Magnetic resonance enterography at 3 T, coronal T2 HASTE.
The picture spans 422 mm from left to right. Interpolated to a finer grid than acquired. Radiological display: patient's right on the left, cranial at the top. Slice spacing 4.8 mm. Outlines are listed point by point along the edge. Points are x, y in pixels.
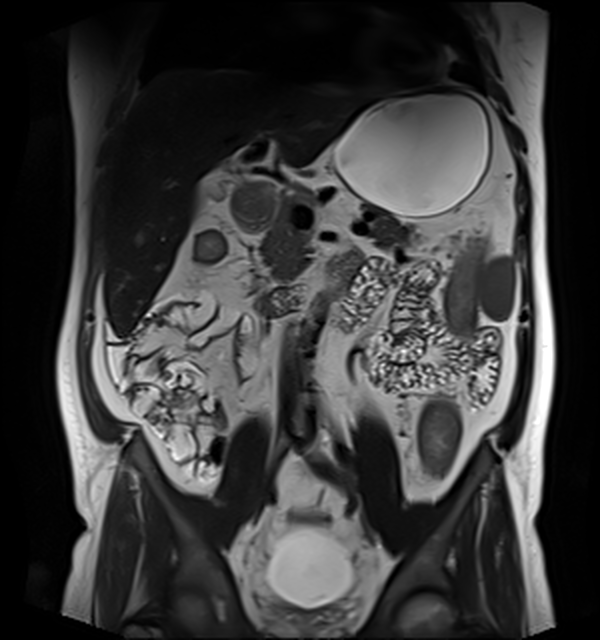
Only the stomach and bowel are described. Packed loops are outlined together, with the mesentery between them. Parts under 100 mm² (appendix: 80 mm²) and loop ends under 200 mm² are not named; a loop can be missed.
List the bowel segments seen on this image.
The slice passes through the stomach, the duodenum on both sides, the jejunum/ileum on both sides, the ascending colon on the right side, the descending colon on the left side and the sigmoid colon.
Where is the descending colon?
Outline 436,394 449,396 463,414 463,435 459,440 459,453 438,451 435,447 422,443 416,433 420,425 422,404; outline 472,234 479,234 489,242 491,255 479,274 473,294 477,302 479,329 473,337 462,339 446,321 442,309 442,286 458,246.
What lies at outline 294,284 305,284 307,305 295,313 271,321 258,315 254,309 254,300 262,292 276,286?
Duodenum.
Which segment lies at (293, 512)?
Sigmoid colon.
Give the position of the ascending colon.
Outline 202,230 219,230 225,236 227,253 217,263 206,265 194,257 196,236.